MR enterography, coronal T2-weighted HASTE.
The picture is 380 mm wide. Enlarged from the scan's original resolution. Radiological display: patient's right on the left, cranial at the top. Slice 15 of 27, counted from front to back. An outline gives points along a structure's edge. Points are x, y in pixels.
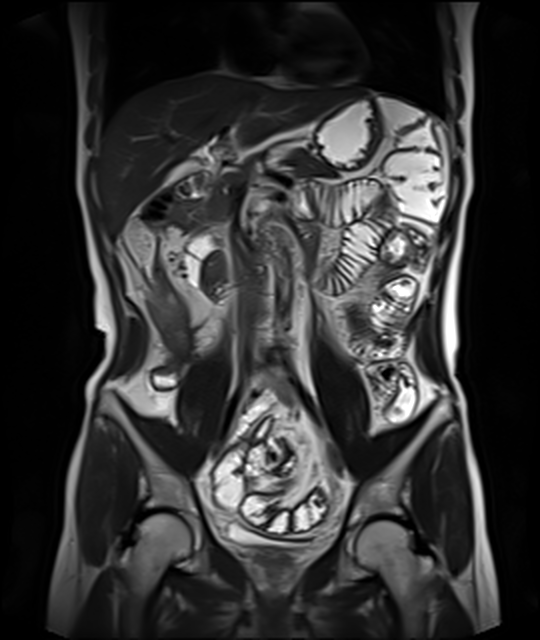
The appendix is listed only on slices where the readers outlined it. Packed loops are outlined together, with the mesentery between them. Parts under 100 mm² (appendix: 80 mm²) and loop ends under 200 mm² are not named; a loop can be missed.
The stomach occupies outline (360, 96) (373, 98) (379, 106) (381, 139) (375, 153) (361, 169) (342, 171) (318, 155) (312, 134) (322, 118).
Duodenum: outline (196, 170) (207, 170) (211, 174) (211, 185) (203, 199) (178, 203) (157, 225) (150, 225) (140, 217) (142, 206) (152, 196).
Jejunum/ileum, 4 separate parts: outline (168, 358) (173, 358) (177, 364) (177, 383) (167, 393) (152, 393) (148, 389) (150, 368) (163, 364); outline (212, 250) (221, 250) (227, 260) (227, 295) (221, 303) (210, 301) (198, 285) (202, 266); outline (254, 404) (267, 406) (263, 415) (273, 418) (271, 433) (281, 436) (277, 447) (283, 459) (269, 473) (282, 482) (290, 478) (291, 481) (279, 491) (250, 489) (241, 496) (237, 509) (222, 509) (212, 501) (210, 470) (230, 445) (238, 418); outline (362, 176) (377, 178) (391, 196) (399, 221) (427, 238) (425, 267) (413, 274) (419, 282) (419, 289) (405, 324) (407, 347) (395, 374) (395, 391) (381, 400) (381, 407) (372, 397) (364, 368) (348, 353) (350, 334) (346, 325) (346, 306) (369, 304) (374, 299) (382, 279) (382, 266) (372, 265) (343, 295) (324, 295) (318, 291) (316, 280) (336, 257) (340, 238) (348, 224) (328, 227) (313, 215) (302, 215) (290, 207) (296, 190) (306, 180) (339, 188) (344, 180).
The cecum lies at outline (174, 338) (193, 340) (191, 355) (183, 363) (176, 363) (174, 356) (164, 347) (164, 342).
The ascending colon is seen at outline (132, 216) (139, 216) (149, 224) (159, 240) (159, 255) (165, 260) (173, 285) (187, 304) (193, 330) (189, 339) (174, 337) (164, 341) (148, 315) (146, 284) (122, 249) (122, 228).
The transverse colon appears in 2 parts: outline (200, 234) (209, 234) (213, 238) (215, 249) (203, 260) (199, 283) (192, 285) (182, 275) (180, 264) (188, 240); outline (380, 98) (397, 98) (413, 104) (421, 108) (431, 121) (418, 125) (409, 132) (403, 143) (394, 145) (394, 136) (380, 115).
The descending colon lies in 2 separate regions: outline (430, 122) (433, 122) (439, 142) (443, 160) (441, 171) (449, 199) (433, 235) (424, 237) (421, 231) (406, 227) (398, 217) (396, 198) (380, 166) (386, 154) (403, 144) (412, 130); outline (402, 360) (409, 362) (415, 370) (419, 382) (419, 409) (405, 423) (396, 423) (384, 419) (380, 410) (396, 393) (396, 374).
The sigmoid colon appears in 2 parts: outline (318, 484) (329, 488) (329, 513) (323, 523) (305, 533) (268, 533) (265, 527) (250, 525) (238, 513) (242, 496) (250, 490) (279, 492) (291, 488) (295, 495) (289, 501) (277, 504) (281, 510) (293, 508); outline (282, 436) (291, 442) (297, 456) (297, 467) (293, 475) (285, 481) (270, 473) (270, 470) (284, 459) (278, 447) (278, 440).